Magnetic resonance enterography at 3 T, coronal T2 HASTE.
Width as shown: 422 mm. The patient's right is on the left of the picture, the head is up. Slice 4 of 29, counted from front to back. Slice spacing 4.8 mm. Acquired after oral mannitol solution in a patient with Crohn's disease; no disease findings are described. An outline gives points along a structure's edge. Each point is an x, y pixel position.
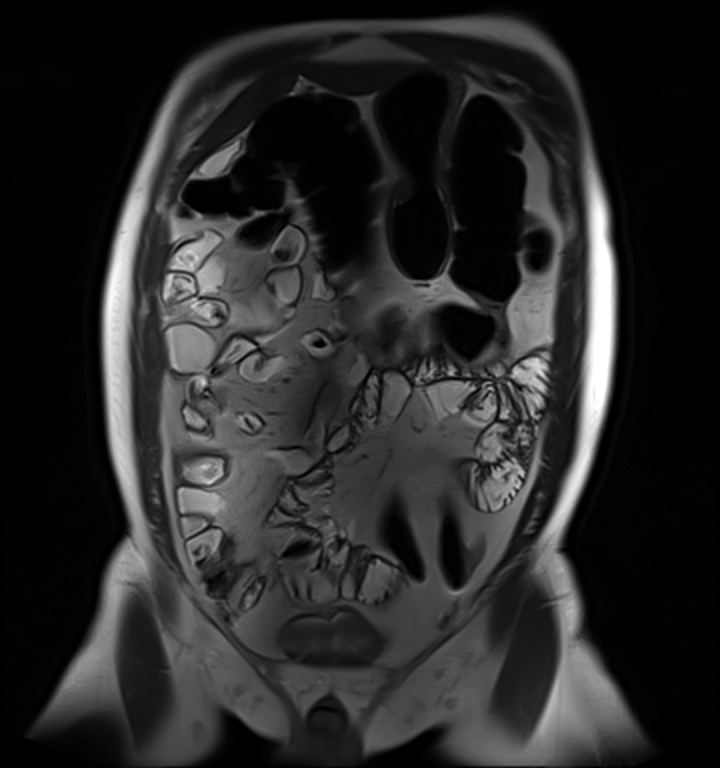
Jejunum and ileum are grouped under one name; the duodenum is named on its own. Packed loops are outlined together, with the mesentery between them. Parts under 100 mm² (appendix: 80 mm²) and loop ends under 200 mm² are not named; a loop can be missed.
This slice shows the stomach, the small bowel on both sides of the midline, the transverse colon on both sides of the midline, the descending colon to the left of the midline and the sigmoid colon.
{"stomach": "outline 424,66 455,74 463,89 441,152 445,167 439,191 449,216 445,265 431,279 408,279 392,261 386,241 388,198 402,176 376,119 374,102 394,82", "small bowel": "outline 180,208 191,216 189,225 194,230 209,228 221,234 223,241 217,253 227,266 227,277 219,295 226,300 257,284 272,267 265,249 246,249 236,243 236,230 260,216 284,210 295,212 295,225 309,238 305,263 315,262 341,302 343,323 378,366 401,366 418,356 441,356 479,366 492,358 513,362 538,346 551,350 547,411 539,424 527,481 515,499 495,513 482,513 468,501 462,480 454,471 456,460 474,455 478,430 455,415 434,417 417,393 395,423 376,421 359,434 353,447 333,456 331,473 335,485 325,500 327,511 356,544 391,560 401,570 399,587 387,603 377,607 357,601 310,605 296,603 279,587 272,587 263,592 253,609 236,611 206,593 198,570 188,561 172,499 170,402 164,387 158,322 154,317 158,284 174,247, not counting the area inside outline 304,298 333,306 323,325 308,327 299,334 301,351 310,360 329,366 333,381 311,409 295,420 291,439 276,445 271,452 279,473 263,516 267,532 265,555 238,559 236,540 218,523 226,511 226,500 216,486 230,475 230,458 221,449 200,441 214,437 214,416 222,411 212,384 228,372 235,372 250,384 265,384 281,374 288,367 286,358 270,353 266,346 296,319; outline 242,410 257,412 265,420 265,429 257,435 242,433 232,421 234,414", "transverse colon": "outline 306,92 339,96 355,102 359,108 381,162 379,179 371,186 375,198 371,225 379,263 387,278 385,301 412,314 444,300 470,301 448,277 456,220 442,183 442,172 448,165 446,142 472,94 489,94 509,110 525,136 521,152 527,168 523,207 533,221 519,236 521,283 505,308 509,330 509,345 505,349 471,361 439,353 390,361 366,347 358,339 364,325 362,314 353,299 328,283 318,261 318,236 310,227 304,200 291,183 275,205 252,209 245,217 208,213 184,199 182,192 192,182 224,183 244,155 248,132 266,106 278,98", "descending colon": "outline 532,222 547,226 555,238 549,267 543,273 530,273 522,267 520,236", "sigmoid colon": "outline 392,492 407,508 425,562 423,581 412,581 376,541 378,514; outline 446,492 453,496 465,541 473,544 481,538 485,542 483,559 467,585 459,591 452,591 444,585 436,561 440,498"}